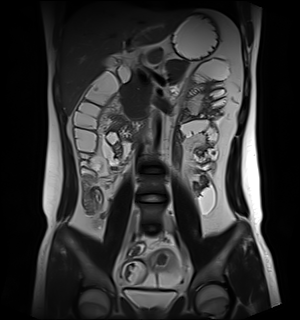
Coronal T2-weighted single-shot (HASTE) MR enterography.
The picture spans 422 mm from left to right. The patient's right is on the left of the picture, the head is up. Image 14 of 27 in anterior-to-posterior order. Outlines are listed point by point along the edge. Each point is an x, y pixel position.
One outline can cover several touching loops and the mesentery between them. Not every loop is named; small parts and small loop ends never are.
{"stomach": "outline (195, 11) (201, 11) (209, 15) (220, 28) (220, 44) (206, 59) (203, 60) (184, 59) (174, 52) (171, 45) (172, 31) (184, 16)", "duodenum": "outline (122, 62) (131, 70) (130, 79) (125, 83) (122, 83) (120, 81) (116, 73) (116, 68); outline (139, 119) (147, 122) (145, 138) (143, 140) (139, 139) (140, 135) (132, 123); outline (176, 82) (181, 83) (182, 87) (177, 97) (173, 98) (168, 87) (168, 84) (173, 84)", "small intestine (jejunum and ileum)": "outline (113, 112) (117, 112) (126, 117) (132, 135) (132, 150) (127, 157) (128, 162) (123, 166) (124, 170) (117, 175) (117, 177) (110, 183) (108, 187) (101, 189) (104, 196) (104, 202) (102, 207) (99, 208) (97, 202) (90, 196) (89, 190) (93, 187) (93, 185) (98, 184) (100, 176) (109, 173) (108, 168) (111, 166) (101, 154) (101, 138) (103, 132) (110, 124) (106, 113); outline (138, 242) (144, 242) (144, 243) (147, 246) (147, 248) (139, 254) (136, 255) (136, 253) (139, 248) (137, 247) (132, 251) (130, 258) (127, 258) (126, 255) (128, 249) (133, 245) (135, 245) (136, 243); outline (218, 80) (221, 80) (227, 88) (227, 99) (222, 109) (222, 116) (212, 122) (218, 129) (218, 140) (215, 146) (219, 155) (212, 178) (212, 184) (216, 189) (216, 206) (207, 215) (202, 216) (202, 213) (199, 210) (196, 202) (195, 195) (188, 188) (188, 182) (195, 173) (194, 171) (198, 168) (193, 160) (192, 151) (194, 148) (203, 144) (206, 141) (206, 138) (203, 133) (199, 132) (182, 139) (178, 119) (183, 109) (188, 108) (193, 115) (196, 115) (201, 109) (202, 99) (204, 97) (202, 94) (194, 95) (188, 99) (185, 98) (185, 95) (194, 85) (200, 85)", "cecum": "outline (83, 179) (91, 184) (92, 187) (88, 190) (88, 194) (97, 204) (97, 213) (92, 216) (88, 216) (84, 208) (81, 205)", "ascending colon": "outline (90, 85) (100, 92) (115, 92) (113, 99) (108, 102) (100, 113) (98, 119) (98, 143) (94, 154) (89, 158) (89, 167) (96, 173) (96, 180) (88, 176) (80, 176) (78, 173) (79, 160) (76, 155) (76, 150) (73, 143) (71, 124) (71, 117) (83, 94)", "transverse colon": "outline (107, 70) (110, 70) (117, 78) (119, 84) (119, 89) (117, 91) (101, 91) (96, 89) (90, 83) (102, 72)", "descending colon": "outline (176, 124) (178, 125) (178, 141) (181, 143) (182, 152) (179, 170) (175, 166) (172, 165) (171, 140); outline (215, 57) (224, 59) (229, 63) (231, 70) (227, 79) (218, 79) (200, 84) (194, 84) (182, 99) (180, 99) (187, 79) (190, 73) (197, 66) (196, 65) (208, 59) (215, 59)", "sigmoid colon": "outline (135, 258) (143, 259) (149, 272) (159, 273) (162, 271) (177, 271) (183, 274) (183, 278) (176, 286) (167, 291) (150, 291) (144, 288) (135, 287) (131, 283) (126, 283) (122, 277) (119, 279) (121, 265) (126, 261); outline (161, 250) (165, 250) (170, 254) (170, 260) (165, 266) (158, 266) (152, 268) (153, 259) (155, 255)"}